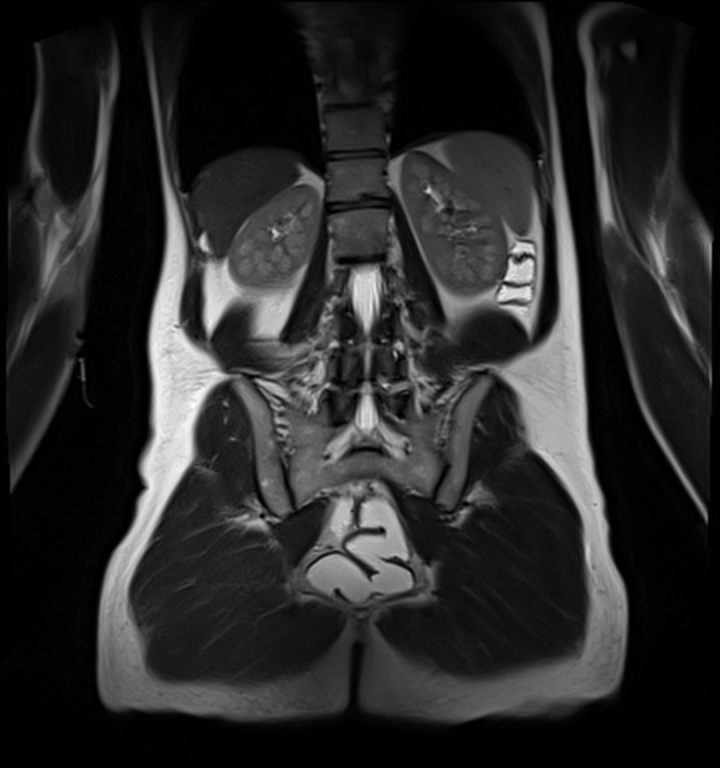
Coronal T2-weighted MRI of the abdomen and pelvis (MR enterography).
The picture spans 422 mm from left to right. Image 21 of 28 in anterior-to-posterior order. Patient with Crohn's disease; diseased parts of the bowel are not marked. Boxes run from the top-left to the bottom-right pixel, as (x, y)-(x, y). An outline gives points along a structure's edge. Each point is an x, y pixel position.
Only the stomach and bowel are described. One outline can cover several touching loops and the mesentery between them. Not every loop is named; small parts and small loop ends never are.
Seen on this image: the descending colon to the left of the midline, the sigmoid colon and the rectum.
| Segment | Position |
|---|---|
| descending colon | box (494, 238)-(537, 311) |
| sigmoid colon | box (332, 494)-(405, 537) |
| rectum | box (304, 528)-(417, 605) |